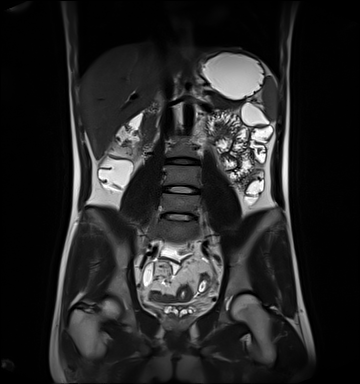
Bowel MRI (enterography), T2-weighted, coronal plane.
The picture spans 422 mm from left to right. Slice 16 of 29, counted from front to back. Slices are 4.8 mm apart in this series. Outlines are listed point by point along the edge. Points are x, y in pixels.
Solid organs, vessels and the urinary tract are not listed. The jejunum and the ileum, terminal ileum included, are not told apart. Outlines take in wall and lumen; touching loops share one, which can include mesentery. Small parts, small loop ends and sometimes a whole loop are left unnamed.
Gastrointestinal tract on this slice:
- Stomach: outline 222,51 245,53 256,58 261,63 265,71 264,83 252,96 237,101 227,99 212,89 198,74 201,63 210,56
- Duodenum: outline 152,102 157,102 158,104 158,111 155,121 156,131 155,136 151,140 151,150 143,157 141,155 143,144 141,141 141,122 146,107
- Jejunum/ileum: outline 159,256 171,261 182,262 181,267 173,277 171,277 170,266 166,262 164,262 161,265 157,262 154,267 152,282 148,286 144,286 142,283 144,267 147,263; outline 182,285 188,285 194,293 191,299 187,301 161,302 152,298 148,293 148,290 151,289 153,292 158,290 163,295 175,296 177,290; outline 204,272 207,273 210,283 205,292 197,294 197,285 200,279 200,274; outline 215,109 227,109 237,114 241,122 249,129 248,147 250,155 258,168 251,175 251,178 243,188 239,188 229,178 207,133 206,118
- Ascending colon: outline 144,109 139,127 140,138 134,143 134,146 127,156 134,166 129,182 121,192 107,190 101,186 97,177 98,164 117,129 131,116
- Descending colon: outline 246,102 251,102 258,106 273,128 273,132 265,144 266,159 262,165 251,155 249,147 250,128 242,122 240,117 241,106; outline 260,170 264,172 264,188 258,199 253,204 249,205 244,200 244,190 251,180 252,175
- Sigmoid colon: outline 163,248 176,250 181,253 187,254 187,256 182,261 171,260 159,255